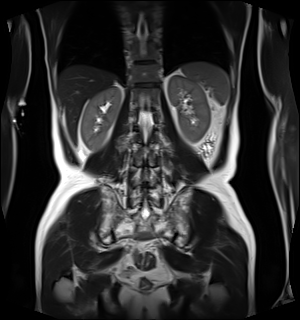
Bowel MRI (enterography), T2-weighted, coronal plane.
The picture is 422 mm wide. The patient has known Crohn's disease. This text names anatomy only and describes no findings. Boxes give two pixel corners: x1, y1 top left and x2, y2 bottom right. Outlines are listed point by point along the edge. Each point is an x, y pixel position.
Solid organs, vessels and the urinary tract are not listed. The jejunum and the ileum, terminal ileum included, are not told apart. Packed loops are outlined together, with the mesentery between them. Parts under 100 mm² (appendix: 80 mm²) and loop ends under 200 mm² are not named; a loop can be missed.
Seen on this image: the small intestine on the left side, the sigmoid colon and the rectum.
{"small intestine": "box x1=197 y1=133 x2=215 y2=157", "sigmoid colon": "outline 135,249 137,249 143,254 145,252 150,252 146,255 143,262 134,263 132,254", "rectum": "outline 149,253 152,253 155,256 156,266 147,271 139,269 134,264 143,263; box x1=138 y1=277 x2=153 y2=291"}